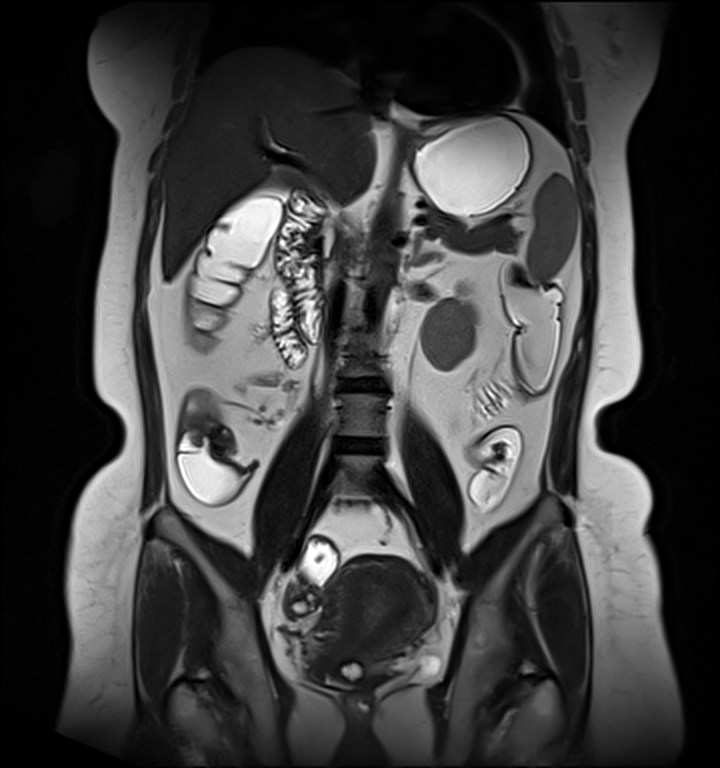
Coronal T2-weighted single-shot (HASTE) MR enterography.
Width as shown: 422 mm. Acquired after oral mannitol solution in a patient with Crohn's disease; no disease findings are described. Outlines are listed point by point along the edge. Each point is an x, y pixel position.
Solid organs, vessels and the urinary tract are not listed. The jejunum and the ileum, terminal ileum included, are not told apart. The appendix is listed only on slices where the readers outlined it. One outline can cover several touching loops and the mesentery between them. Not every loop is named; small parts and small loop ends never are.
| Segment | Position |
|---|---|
| stomach | outline 486,114 509,114 523,124 535,144 531,173 519,191 491,213 452,215 418,191 410,171 410,156 424,140 448,126 |
| duodenum | outline 294,188 313,190 325,202 329,212 323,221 309,230 305,244 308,254 317,254 319,263 315,266 315,273 325,302 323,333 315,345 310,345 302,337 294,317 292,296 274,273 276,236 284,223 284,206 |
| small intestine | outline 208,420 225,424 231,430 239,446 233,455 210,441 206,433; outline 272,288 283,288 287,292 295,327 307,344 309,359 299,369 292,369 282,361 270,337 268,294; outline 308,594 315,596 316,606 325,608 323,619 317,625 331,628 331,637 320,639 314,637 311,631 302,633 290,627 292,620 299,620 310,611; outline 494,378 511,380 515,397 491,423 472,423 470,400 474,397 474,388 |
| cecum | outline 188,430 205,434 247,472 249,481 233,501 221,507 204,505 194,501 184,489 172,456 174,438 |
| ascending colon | outline 196,386 215,396 223,419 208,419 203,433 188,429 176,435 178,404; outline 262,194 273,194 283,202 281,223 267,244 267,255 259,269 237,286 243,293 231,304 229,321 211,332 215,347 207,353 198,351 186,341 182,284 188,274 194,273 194,256 206,249 210,226 217,226 232,206 |
| descending colon | outline 498,424 515,426 523,436 523,457 513,477 491,467 472,465 464,455 472,440; outline 504,260 521,264 532,284 559,284 565,294 553,387 549,393 527,401 520,399 514,387 512,338 516,332 512,322 506,321 498,297 498,268 |
| sigmoid colon | outline 294,594 307,596 309,611 303,617 294,615 288,607 288,600; outline 312,534 327,536 339,550 337,569 323,587 310,583 296,565; outline 484,468 511,476 511,487 501,500 501,507 487,513 478,511 466,493 470,476 |
| rectum | outline 344,692 365,692 373,696 371,711 363,721 356,721 346,711 342,703 |